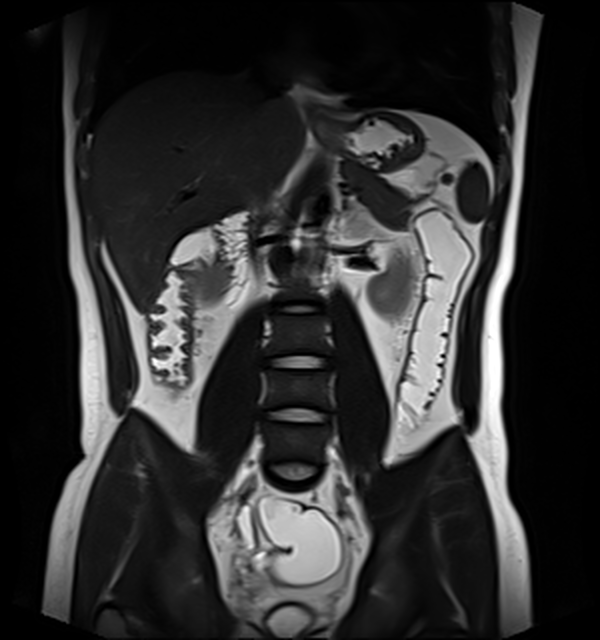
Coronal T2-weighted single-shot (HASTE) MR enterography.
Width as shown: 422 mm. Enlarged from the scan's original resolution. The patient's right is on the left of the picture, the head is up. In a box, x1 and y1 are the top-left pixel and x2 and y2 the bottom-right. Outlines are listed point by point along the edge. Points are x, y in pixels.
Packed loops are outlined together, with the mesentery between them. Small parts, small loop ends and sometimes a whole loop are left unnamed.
The slice passes through the stomach on the patient's left, the duodenum on the patient's right, the small bowel on the patient's right, the ascending colon on the patient's right, the transverse colon on the patient's left, the descending colon on the patient's left, the sigmoid colon and the rectum.
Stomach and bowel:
- Stomach: box x1=340 y1=112 x2=427 y2=173
- Duodenum: box x1=212 y1=210 x2=251 y2=307
- Small bowel: outline 240,506 251,508 259,547 265,550 261,567 256,567 252,558 242,551 234,531 234,516
- Ascending colon: outline 202,226 213,226 217,251 215,261 196,271 189,280 189,297 193,304 193,381 189,387 174,391 156,383 150,375 146,361 146,314 164,285 162,280 174,244 184,234
- Transverse colon: box x1=396 y1=170 x2=419 y2=197
- Descending colon: outline 424,200 435,200 449,212 473,248 473,263 465,274 453,308 443,383 427,415 417,422 415,429 406,429 396,419 394,402 396,382 406,359 408,334 422,299 426,275 424,256 412,227 414,212
- Sigmoid colon: box x1=254 y1=494 x2=307 y2=547
- Rectum: box x1=262 y1=602 x2=315 y2=639; outline 308,506 321,508 337,524 343,540 343,565 333,577 319,585 276,585 268,575 270,550 287,548 302,535